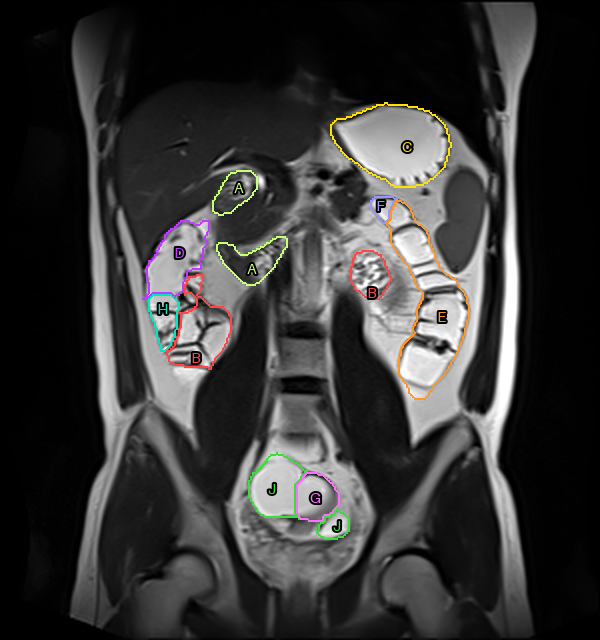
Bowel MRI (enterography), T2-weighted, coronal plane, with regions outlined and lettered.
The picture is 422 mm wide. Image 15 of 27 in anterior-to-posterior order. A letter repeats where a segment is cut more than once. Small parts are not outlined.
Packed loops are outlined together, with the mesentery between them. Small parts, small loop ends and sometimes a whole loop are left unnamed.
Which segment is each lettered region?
A: duodenum
B: small intestine (jejunum and ileum)
C: stomach
D: ascending colon
E: descending colon
F: transverse colon
G: rectum
H: cecum
J: sigmoid colon